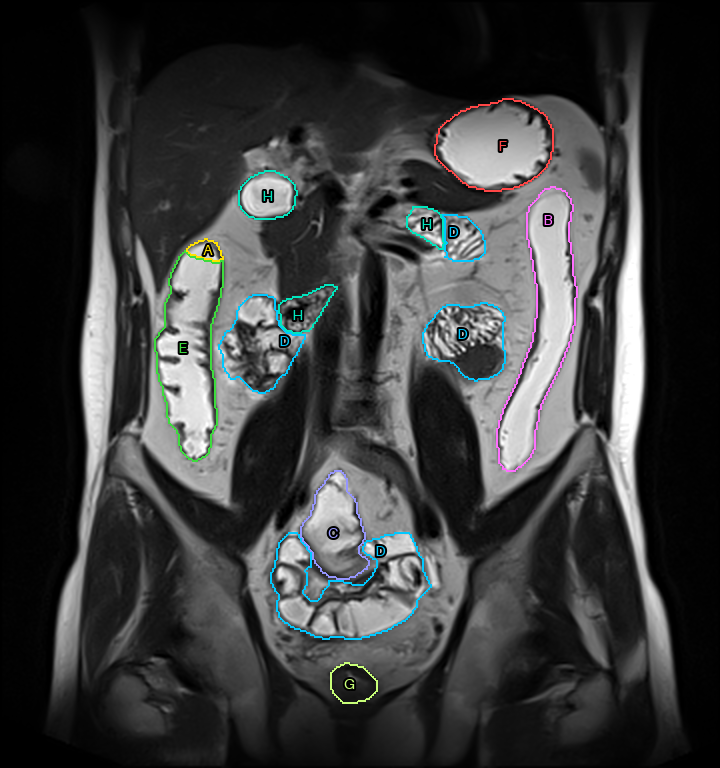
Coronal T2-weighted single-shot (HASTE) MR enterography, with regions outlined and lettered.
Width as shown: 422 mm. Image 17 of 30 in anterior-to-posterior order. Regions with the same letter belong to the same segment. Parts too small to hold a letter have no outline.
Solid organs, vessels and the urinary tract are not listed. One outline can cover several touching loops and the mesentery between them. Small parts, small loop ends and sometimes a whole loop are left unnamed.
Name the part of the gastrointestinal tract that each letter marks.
A: transverse colon
B: descending colon
C: sigmoid colon
D: small intestine (jejunum and ileum)
E: ascending colon
F: stomach
G: rectum
H: duodenum